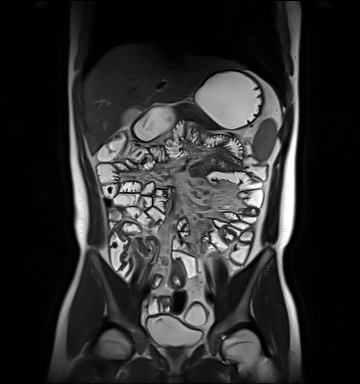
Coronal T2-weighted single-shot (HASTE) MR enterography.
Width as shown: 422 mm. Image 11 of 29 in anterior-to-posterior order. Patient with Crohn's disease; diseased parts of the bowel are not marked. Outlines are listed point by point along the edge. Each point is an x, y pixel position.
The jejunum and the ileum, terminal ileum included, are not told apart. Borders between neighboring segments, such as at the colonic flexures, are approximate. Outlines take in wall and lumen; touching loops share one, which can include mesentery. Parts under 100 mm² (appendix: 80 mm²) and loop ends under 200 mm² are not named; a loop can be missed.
The slice passes through the stomach on both sides, the small intestine (jejunum and ileum) on both sides, the cecum on the right side, the ascending colon on the right side, the transverse colon on the right side, the descending colon on the left side and the sigmoid colon.
{"stomach": "outline 158,104 169,105 174,109 176,114 174,125 150,141 144,142 136,139 130,130 131,124 150,107; outline 228,69 243,71 254,77 260,84 264,96 261,112 254,121 248,126 234,130 223,129 217,125 195,103 193,98 195,91 206,78 215,72", "small intestine (jejunum and ileum)": "outline 179,120 194,123 203,128 206,132 229,133 232,136 238,137 244,146 244,170 262,183 261,188 264,197 256,221 241,231 224,252 204,254 194,250 191,254 201,260 201,270 196,275 186,278 183,286 169,291 164,288 164,285 166,284 168,287 170,286 169,277 172,269 171,241 176,233 176,223 180,218 186,217 190,232 183,238 183,240 189,243 194,250 197,250 200,238 210,229 212,218 221,219 221,213 223,211 236,213 240,209 246,207 237,195 238,187 223,179 212,185 203,177 192,177 189,174 189,167 208,154 203,151 194,151 179,159 156,163 150,170 138,169 122,173 122,183 125,180 138,181 143,184 153,181 159,188 168,185 175,187 175,192 170,198 171,208 157,231 148,232 143,229 137,235 142,238 153,235 157,239 155,263 149,264 147,260 136,256 133,274 130,280 126,282 117,274 117,272 126,266 126,252 130,246 130,240 127,237 121,237 114,231 114,226 123,218 121,209 103,195 96,166 101,162 113,163 121,161 129,154 133,143 144,146 162,144; outline 160,295 169,296 169,312 151,315 147,311 147,304 151,298; outline 156,274 161,275 162,279 157,287 153,288 152,287 153,277", "cecum": "outline 113,228 112,230 119,237 129,240 129,246 125,252 125,266 119,271 114,270 109,261 107,239 110,229", "ascending colon": "outline 103,197 109,199 114,206 120,209 122,217 119,222 109,229", "transverse colon": "outline 119,131 126,131 132,143 128,154 119,157 114,161 100,161 95,165 98,149", "descending colon": "outline 246,129 251,130 250,146 252,149 252,157 259,164 268,164 267,177 265,181 260,180 247,172 244,166 244,159 247,156 247,152 245,145 242,142 242,137", "sigmoid colon": "outline 179,287 183,287 186,290 188,298 183,311 176,315 170,313 170,296; outline 193,301 199,301 208,311 206,322 198,327 190,326 183,318 186,310; outline 252,225 254,228 254,240 245,263 241,267 230,268 228,263 229,253 238,241 241,232"}